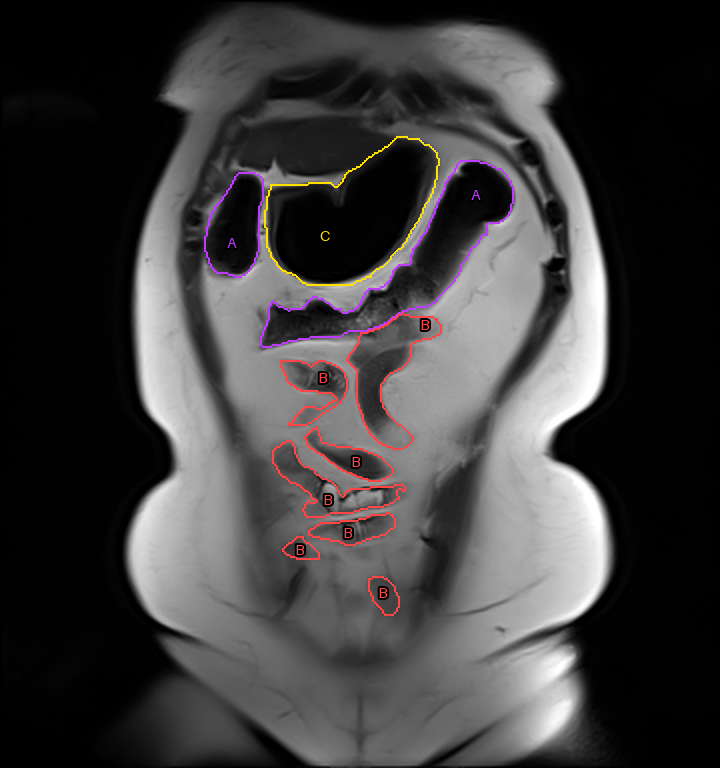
MR enterography, coronal T2-weighted HASTE, with lettered outlines.
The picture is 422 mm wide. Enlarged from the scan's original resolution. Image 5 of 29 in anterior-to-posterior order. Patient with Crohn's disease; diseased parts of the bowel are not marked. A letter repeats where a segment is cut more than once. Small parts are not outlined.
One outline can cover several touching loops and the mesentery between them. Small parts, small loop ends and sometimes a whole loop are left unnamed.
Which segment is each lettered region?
A: transverse colon
B: small intestine
C: stomach